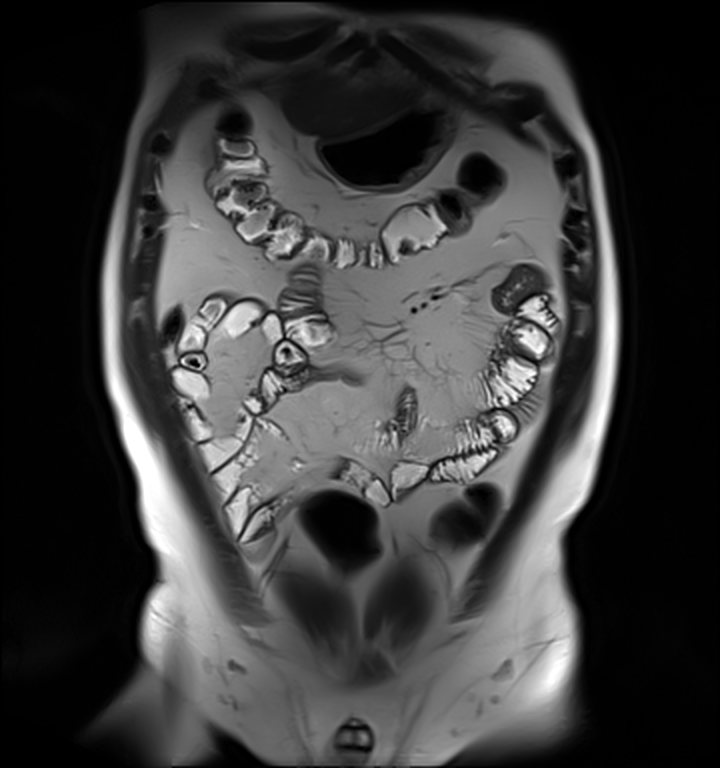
Coronal T2-weighted single-shot (HASTE) MR enterography.
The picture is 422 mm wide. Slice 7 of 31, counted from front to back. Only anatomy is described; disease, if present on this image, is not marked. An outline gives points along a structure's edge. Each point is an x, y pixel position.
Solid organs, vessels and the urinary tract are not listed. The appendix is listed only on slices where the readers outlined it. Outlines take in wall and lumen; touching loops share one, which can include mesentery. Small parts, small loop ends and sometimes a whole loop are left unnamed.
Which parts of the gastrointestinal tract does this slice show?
Seen on this image: the stomach, the small intestine (jejunum and ileum) on both sides of the midline, the transverse colon on both sides of the midline and the sigmoid colon on both sides of the midline.
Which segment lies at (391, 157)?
Stomach.
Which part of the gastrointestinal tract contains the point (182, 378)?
Small intestine (jejunum and ileum).
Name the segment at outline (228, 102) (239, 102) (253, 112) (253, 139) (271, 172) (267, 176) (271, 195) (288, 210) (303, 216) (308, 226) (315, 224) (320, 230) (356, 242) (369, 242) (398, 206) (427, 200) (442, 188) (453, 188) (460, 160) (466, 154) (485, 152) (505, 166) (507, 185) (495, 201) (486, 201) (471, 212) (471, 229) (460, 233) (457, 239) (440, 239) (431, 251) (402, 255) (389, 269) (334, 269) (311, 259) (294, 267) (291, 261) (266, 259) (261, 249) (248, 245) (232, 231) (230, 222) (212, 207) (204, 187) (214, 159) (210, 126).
Transverse colon.
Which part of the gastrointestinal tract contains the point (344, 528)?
Sigmoid colon.